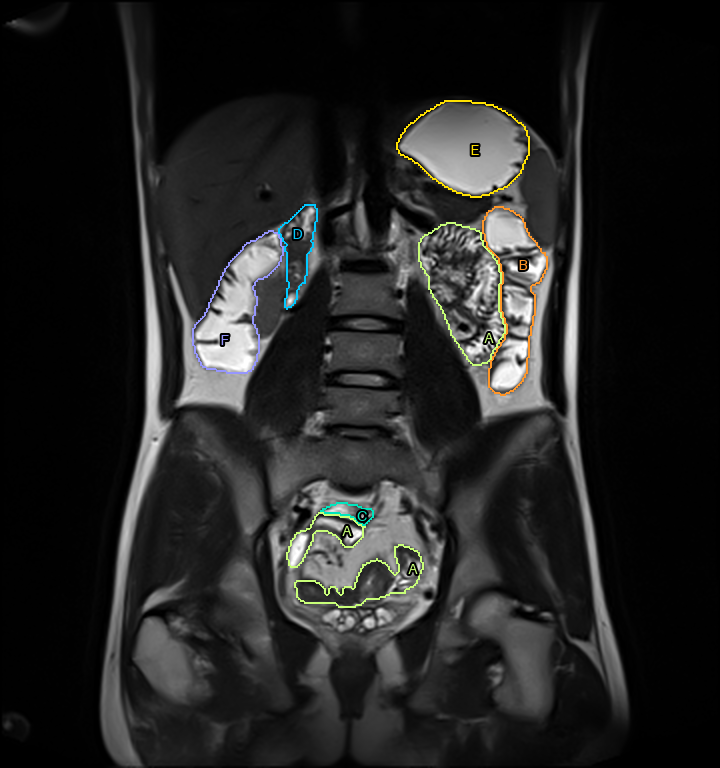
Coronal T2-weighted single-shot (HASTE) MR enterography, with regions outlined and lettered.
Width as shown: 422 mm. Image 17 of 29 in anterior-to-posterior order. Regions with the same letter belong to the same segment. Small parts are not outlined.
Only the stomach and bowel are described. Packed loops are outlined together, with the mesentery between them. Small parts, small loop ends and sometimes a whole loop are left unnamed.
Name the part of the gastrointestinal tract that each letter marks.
A: small intestine
B: descending colon
C: sigmoid colon
D: duodenum
E: stomach
F: ascending colon